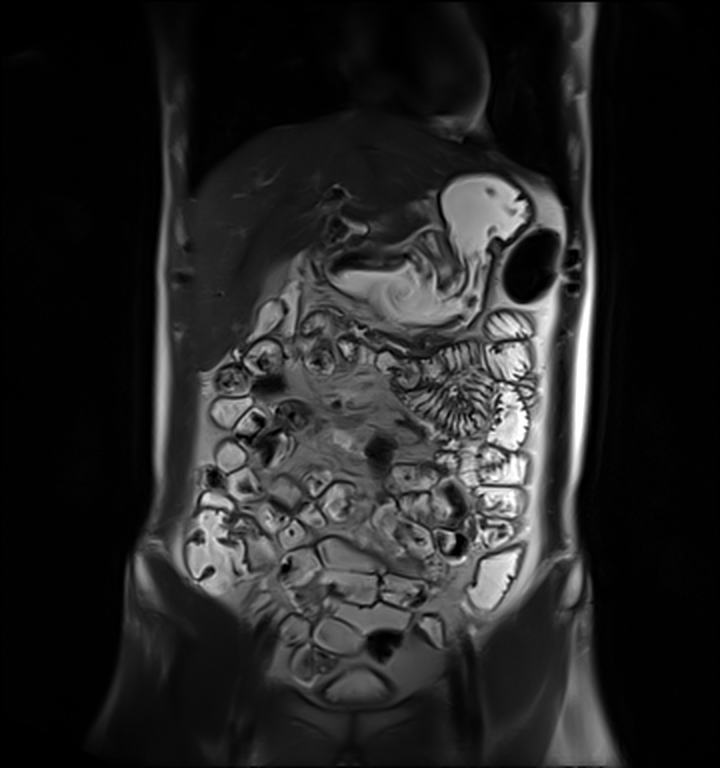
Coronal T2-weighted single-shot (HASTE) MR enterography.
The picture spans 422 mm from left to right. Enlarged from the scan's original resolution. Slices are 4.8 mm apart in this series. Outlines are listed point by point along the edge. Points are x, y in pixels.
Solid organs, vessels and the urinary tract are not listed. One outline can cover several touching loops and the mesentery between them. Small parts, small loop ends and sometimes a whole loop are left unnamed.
Stomach and bowel:
- Stomach: outline 468,170 507,174 531,196 535,206 531,225 497,256 485,309 471,327 463,331 398,329 380,319 367,305 332,289 314,271 322,220 330,214 347,214 363,218 380,242 407,244 449,276 454,262 444,239 436,196 450,176
- Small intestine (jejunum and ileum): outline 500,308 527,312 535,322 531,345 537,401 529,410 529,433 521,448 529,456 529,475 525,482 527,505 519,518 517,533 497,549 474,545 465,561 450,565 441,585 413,610 401,645 387,661 380,663 367,653 358,653 342,657 327,673 311,679 300,677 290,661 292,652 278,639 272,620 246,607 246,596 260,588 267,588 282,604 286,594 278,581 276,564 256,573 248,561 248,546 251,554 252,544 228,525 236,502 226,493 224,478 212,465 214,448 228,432 208,419 208,406 216,397 216,370 228,361 232,350 252,340 264,336 287,340 298,334 306,338 314,334 343,336 374,350 425,358 439,354 454,340 483,338 486,316, minus the area inside outline 292,364 318,376 331,376 340,366 371,364 389,378 391,391 413,416 407,420 407,427 422,442 433,446 427,459 395,463 392,454 396,444 389,437 376,435 363,448 367,461 383,480 383,493 371,508 367,525 383,534 385,545 354,543 335,533 318,535 322,528 341,522 352,511 356,486 351,481 334,477 325,467 312,467 299,479 278,473 266,485 252,465 255,460 260,470 277,468 296,451 296,434 314,419 310,406 301,399 268,401 286,391 284,370; outline 424,230 437,230 443,236 445,255 441,259 434,259 414,245 414,238
- Cecum: outline 190,514 208,530 231,530 247,542 249,573 223,595 204,593 184,569 182,532
- Ascending colon: outline 206,466 221,474 223,489 235,502 235,511 227,518 229,531 208,529 192,513 202,491 198,483 200,470
- Transverse colon: outline 292,282 301,282 303,286 300,324 306,314 320,304 331,304 350,320 370,328 381,326 414,336 439,332 453,343 439,353 408,357 374,349 363,341 343,335 314,333 306,337 302,335 299,323 291,337 264,335 250,339 248,334 252,331 258,306 277,296; outline 540,226 559,234 559,249 553,266 555,279 539,301 514,303 502,287 504,262 510,250
- Descending colon: outline 522,540 527,544 523,565 503,601 481,617 460,611 458,606 472,603 464,599 468,596 462,590 470,581 478,558
- Sigmoid colon: outline 422,612 439,612 457,622 461,628 459,641 449,649 434,649 416,637 412,620